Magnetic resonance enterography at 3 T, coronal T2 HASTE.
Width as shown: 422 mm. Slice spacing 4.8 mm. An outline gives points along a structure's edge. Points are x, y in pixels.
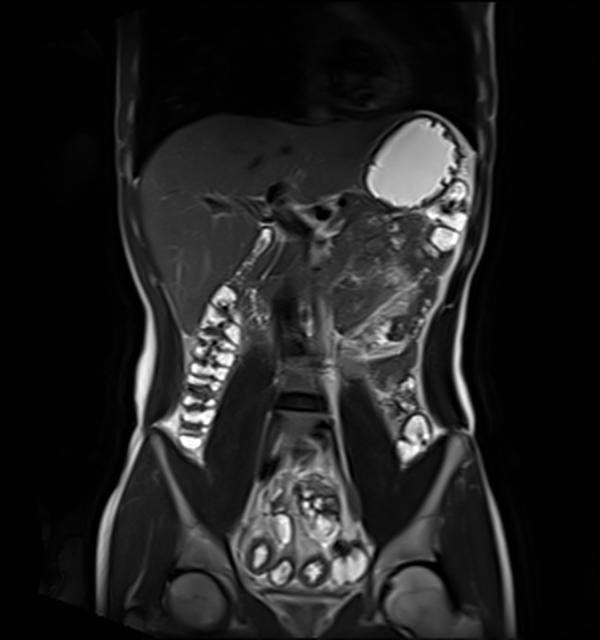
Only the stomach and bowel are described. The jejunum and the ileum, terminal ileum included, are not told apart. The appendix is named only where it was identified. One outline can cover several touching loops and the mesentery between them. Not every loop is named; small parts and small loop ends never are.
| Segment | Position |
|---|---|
| stomach | outline 416,114 429,114 449,126 459,144 461,161 455,179 441,195 419,209 396,211 368,195 362,185 362,174 378,142 396,124 |
| duodenum | outline 262,226 273,228 277,235 273,247 255,258 255,269 247,276 247,285 263,294 263,301 271,312 271,321 263,329 250,329 238,301 238,292 226,280 232,279 236,266 246,255 252,238; outline 356,216 361,216 383,238 381,251 368,249 363,253 350,253 329,285 318,285 305,293 290,291 290,280 303,276 332,255 336,238 |
| small intestine (jejunum and ileum) | outline 256,538 265,538 271,544 273,555 270,564 275,564 280,558 291,558 295,569 299,570 308,558 323,554 331,562 327,568 329,583 308,587 301,581 292,579 281,587 272,585 267,579 248,569 246,554 252,540; outline 276,486 283,488 281,497 293,520 293,539 283,549 276,547 274,518 268,505 268,496; outline 308,476 319,476 337,494 341,504 341,529 337,541 332,541 327,547 310,537 310,522 298,509 294,486 300,478; outline 374,214 415,214 429,224 432,244 438,248 453,248 449,263 439,276 435,301 425,314 417,338 417,359 411,370 415,378 417,409 401,419 392,417 386,405 390,394 380,391 370,375 370,362 378,355 378,350 370,349 370,344 374,341 372,330 384,318 403,314 408,309 418,295 418,284 409,277 394,279 397,286 395,299 380,303 369,319 347,335 340,333 336,322 326,315 334,284 348,264 368,250 383,252 390,249 386,247 384,234 378,235 368,225 368,218, minus the area inside outline 420,236 425,236 427,245 422,245 420,243 |
| ascending colon | outline 218,284 229,284 237,294 243,312 243,345 237,352 237,363 227,372 221,389 215,394 215,417 207,426 203,443 188,451 176,439 176,414 180,411 186,372 192,361 194,330 |
| transverse colon | outline 456,178 461,178 469,188 469,219 453,247 438,247 430,241 430,224 424,217 424,206 441,196 |
| sigmoid colon | outline 338,540 363,542 367,546 369,559 363,579 351,585 332,587 328,579 328,568 332,563 328,557 328,546; outline 416,410 427,416 431,424 431,437 411,461 402,463 396,453 398,430 406,416 |